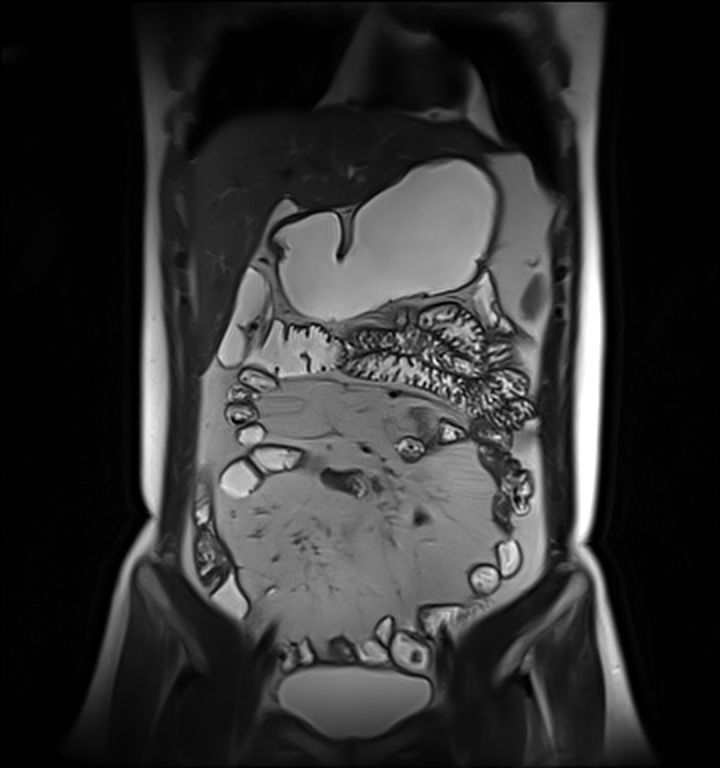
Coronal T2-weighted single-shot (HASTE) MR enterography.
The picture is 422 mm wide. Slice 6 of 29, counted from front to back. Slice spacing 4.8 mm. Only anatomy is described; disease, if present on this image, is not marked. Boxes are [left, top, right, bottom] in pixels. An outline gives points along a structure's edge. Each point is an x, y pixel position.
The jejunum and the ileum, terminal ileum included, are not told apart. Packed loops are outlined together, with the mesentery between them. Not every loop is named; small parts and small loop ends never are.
Seen on this image: the stomach on both sides, the small bowel on both sides, the cecum on the right side, the ascending colon on the right side, the transverse colon on both sides and the descending colon on the left side.
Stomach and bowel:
- Stomach: box [268, 154, 503, 323]
- Small bowel: box [210, 572, 251, 621]; outline 242,368 253,368 279,380 275,389 262,391 255,402 259,421 267,430 265,441 299,446 312,458 325,456 329,467 336,470 361,470 373,484 365,497 328,489 317,473 301,469 280,471 266,477 251,495 243,499 234,499 220,491 220,472 230,460 246,453 246,448 234,437 234,426 222,413 226,405 226,390 236,381; outline 444,300 463,304 477,312 486,326 513,336 519,367 529,376 537,421 529,431 518,431 511,446 511,453 531,472 535,486 529,513 513,518 513,537 523,548 523,563 511,579 499,580 497,591 487,598 489,603 481,611 437,630 429,642 431,665 421,673 402,673 393,661 389,669 322,663 284,673 278,667 278,646 288,640 306,636 316,642 334,636 361,640 372,633 384,614 395,618 394,630 409,628 419,636 418,608 422,604 457,604 467,600 472,593 466,583 470,568 482,562 496,563 496,544 506,532 492,521 490,504 496,484 478,461 478,446 469,439 442,445 415,463 400,459 394,447 402,436 420,433 418,422 408,415 410,408 429,408 438,420 447,418 462,426 468,425 468,414 419,387 366,381 334,371 346,359 346,348 338,336 345,336 362,324 385,326 386,314 396,306 425,306
- Cecum: outline 192,540 221,556 231,564 231,571 211,585 198,583 194,577
- Ascending colon: outline 206,464 211,466 211,517 231,546 229,557 200,543 194,531 192,494 198,472; outline 230,318 234,328 247,330 249,349 233,371 224,371 214,361 214,354
- Transverse colon: outline 250,262 267,276 276,316 288,324 321,324 341,340 345,359 339,367 309,379 276,379 253,367 238,367 250,349 250,334 247,329 234,327 231,317 227,323 226,320 238,274; outline 482,274 483,317 474,309 470,301 470,292 474,287 474,282
- Descending colon: outline 486,270 491,272 499,288 501,313 517,322 533,338 531,343 522,343 513,335 500,333 484,323